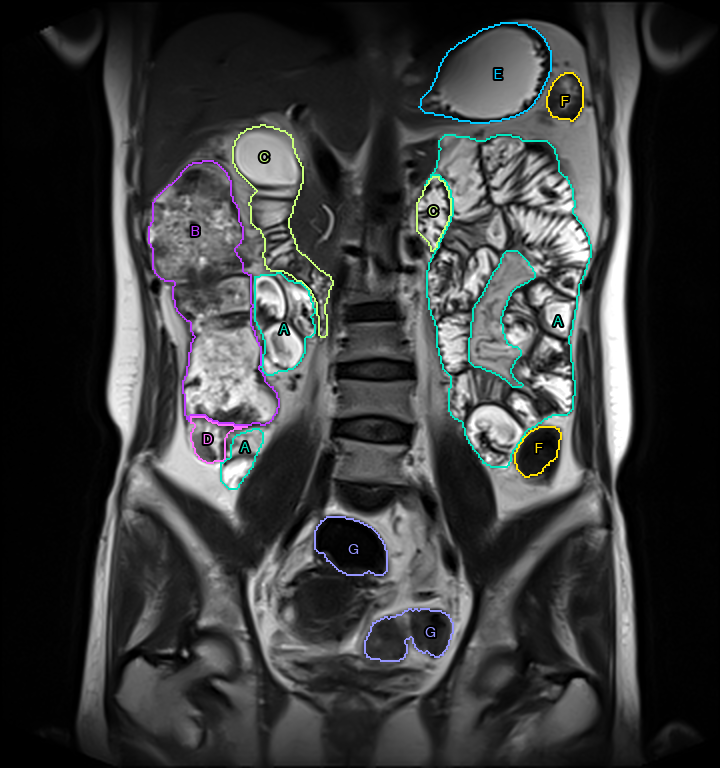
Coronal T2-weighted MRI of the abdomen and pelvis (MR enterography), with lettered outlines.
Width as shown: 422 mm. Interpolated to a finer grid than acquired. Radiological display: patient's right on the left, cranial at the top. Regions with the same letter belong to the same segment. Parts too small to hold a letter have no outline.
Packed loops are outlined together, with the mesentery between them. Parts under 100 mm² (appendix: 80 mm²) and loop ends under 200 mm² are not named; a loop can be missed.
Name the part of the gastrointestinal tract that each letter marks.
A: small intestine (jejunum and ileum)
B: ascending colon
C: duodenum
D: cecum
E: stomach
F: descending colon
G: sigmoid colon